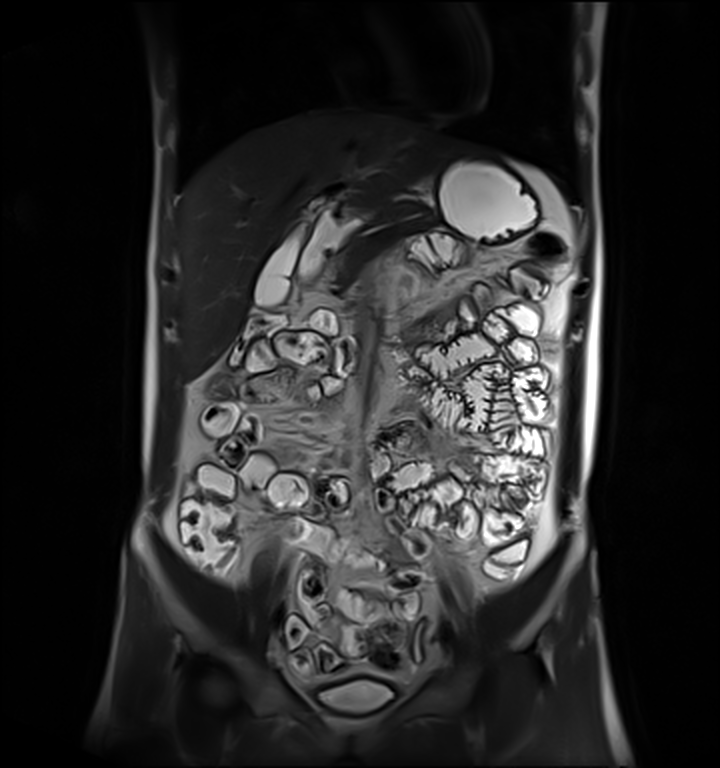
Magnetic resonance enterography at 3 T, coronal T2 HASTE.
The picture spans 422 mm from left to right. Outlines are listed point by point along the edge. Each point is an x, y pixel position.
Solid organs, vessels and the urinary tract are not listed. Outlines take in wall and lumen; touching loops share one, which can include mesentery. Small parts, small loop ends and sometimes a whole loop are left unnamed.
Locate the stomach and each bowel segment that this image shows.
The stomach lies in 2 separate regions: outline 408,268 429,280 429,295 437,306 435,311 419,319 400,315 390,307 386,297 388,278; outline 456,158 495,158 517,170 539,198 541,221 515,241 495,247 472,245 448,229 436,209 434,180.
The duodenum is seen at outline 322,210 331,210 334,216 344,220 357,218 359,221 347,239 327,254 325,269 317,281 300,285 294,279 294,264 310,224.
The small bowel appears in 2 parts: outline 510,302 529,302 541,308 539,357 551,372 549,413 543,420 543,425 551,430 547,485 541,501 529,512 527,527 511,541 495,547 488,547 479,539 434,539 421,562 425,577 419,584 419,615 409,628 407,645 394,651 385,665 354,659 335,673 298,671 290,663 290,654 282,641 288,614 298,611 296,578 300,556 292,539 294,518 270,509 257,493 238,487 236,474 218,463 216,442 198,427 198,416 208,403 204,393 208,378 224,369 228,352 238,342 273,336 288,328 303,328 312,310 333,310 341,322 341,333 351,334 357,340 355,369 345,387 341,393 308,407 302,401 302,386 310,379 310,372 300,369 287,395 269,403 252,403 247,408 261,424 261,437 255,447 273,454 284,470 299,470 314,478 345,476 351,490 349,505 345,511 330,513 327,523 352,546 385,554 396,545 396,538 386,529 384,516 374,505 374,486 366,469 368,448 382,428 400,420 420,421 416,398 398,377 400,334 410,348 453,340 471,330 492,306, excluding the area inside outline 434,426 458,436 483,436 489,449 464,445 445,462 443,471 438,471 429,459 394,461 394,456 421,450 424,447 424,428, outline 338,562 354,570 373,570 381,574 385,578 385,589 346,585 340,587 330,601 326,597 326,568 and outline 312,632 317,632 323,637 319,641 316,641 313,645 308,645 306,642 308,641 308,638; outline 434,230 455,236 471,250 471,263 465,269 448,267 432,275 419,263 408,259 408,244.
The cecum occupies outline 180,498 205,500 223,533 239,536 241,559 225,577 220,579 200,571 186,557 176,535 176,506.
The ascending colon is seen at outline 206,460 235,474 235,525 229,529 222,529 214,521 212,506 205,499 180,497 184,478.
The transverse colon lies in 2 separate regions: outline 260,312 287,312 289,325 273,335 258,333 254,329 254,314; outline 540,230 561,236 567,253 563,261 545,270 551,287 539,303 530,303 517,295 500,291 493,305 463,335 421,347 404,343 402,332 408,324 445,308 474,280 487,280 492,274 503,272 510,264 525,258 528,238.
The descending colon is seen at outline 526,530 531,530 531,549 525,563 511,579 488,581 480,571 486,554 492,548 511,542.
The sigmoid colon occupies outline 420,616 429,618 429,627 425,634 425,659 418,665 410,659 408,650 414,622.